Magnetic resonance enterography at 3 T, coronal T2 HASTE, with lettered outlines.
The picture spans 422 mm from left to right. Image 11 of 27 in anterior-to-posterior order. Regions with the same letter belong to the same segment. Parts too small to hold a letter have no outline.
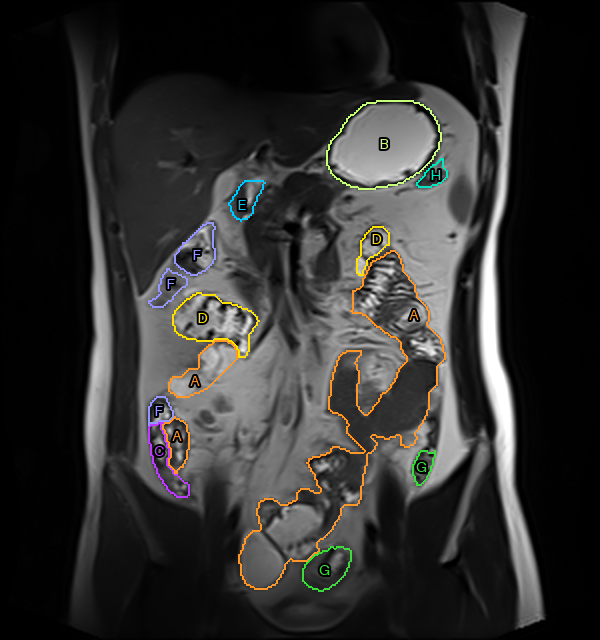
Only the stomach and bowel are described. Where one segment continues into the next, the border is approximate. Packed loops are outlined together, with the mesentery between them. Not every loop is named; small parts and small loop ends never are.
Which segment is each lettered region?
A: small bowel
B: stomach
C: cecum
D: transverse colon
E: duodenum
F: ascending colon
G: sigmoid colon
H: descending colon